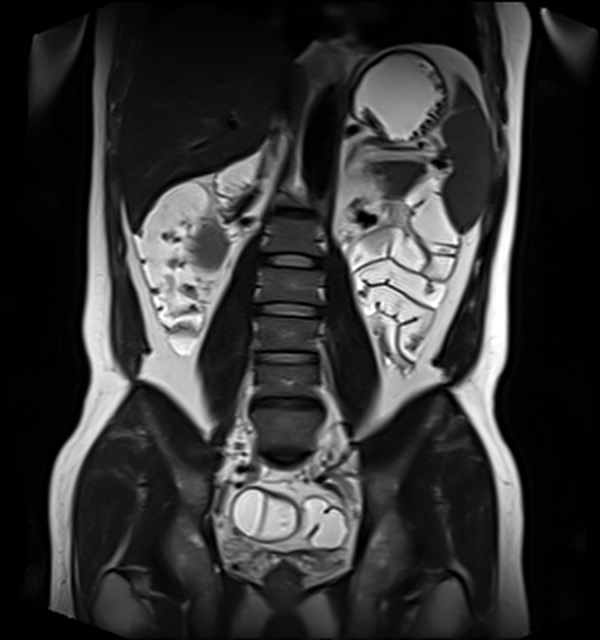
MR enterography, coronal T2-weighted HASTE.
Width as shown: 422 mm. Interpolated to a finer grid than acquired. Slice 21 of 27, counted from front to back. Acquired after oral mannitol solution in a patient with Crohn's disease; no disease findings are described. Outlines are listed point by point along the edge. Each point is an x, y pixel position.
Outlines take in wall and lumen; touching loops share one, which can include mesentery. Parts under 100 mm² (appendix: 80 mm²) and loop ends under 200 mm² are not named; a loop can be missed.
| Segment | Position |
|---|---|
| stomach | outline (398, 48) (417, 50) (431, 58) (447, 86) (443, 117) (431, 131) (411, 143) (388, 143) (373, 127) (350, 115) (350, 90) (362, 68) (380, 54) |
| duodenum | outline (254, 154) (261, 156) (259, 175) (257, 181) (231, 208) (227, 221) (237, 224) (237, 241) (228, 243) (224, 239) (224, 228) (220, 225) (214, 203) (212, 178) (224, 166) |
| small intestine | outline (382, 224) (393, 224) (400, 230) (411, 232) (427, 254) (421, 272) (425, 279) (428, 282) (443, 280) (447, 284) (445, 301) (423, 342) (421, 357) (409, 375) (402, 375) (388, 357) (378, 316) (375, 313) (366, 315) (362, 311) (348, 261) (352, 242) |
| ascending colon | outline (182, 180) (203, 182) (213, 192) (207, 221) (183, 238) (185, 261) (197, 278) (197, 297) (203, 304) (203, 327) (195, 338) (191, 353) (185, 357) (176, 355) (168, 345) (168, 334) (154, 315) (134, 251) (134, 234) (144, 214) (168, 186) |
| descending colon | outline (382, 332) (383, 332) (383, 341) (385, 342) (385, 351) (387, 352) (387, 357) (393, 362) (393, 365) (399, 370) (399, 373) (401, 375) (398, 375) (397, 373) (390, 371) (382, 363) (382, 360) (380, 359) (380, 346) (378, 345) (378, 338) (380, 337) (380, 334); outline (428, 176) (441, 182) (447, 213) (461, 234) (461, 249) (449, 283) (443, 279) (426, 279) (422, 272) (428, 254) (422, 242) (408, 229) (408, 208) (404, 198) |
| sigmoid colon | outline (248, 486) (261, 486) (285, 494) (298, 504) (312, 494) (325, 498) (347, 516) (349, 535) (345, 543) (335, 551) (324, 551) (312, 547) (301, 533) (277, 543) (260, 543) (240, 535) (230, 521) (230, 504) (234, 496) |
| rectum | outline (280, 560) (287, 560) (301, 570) (303, 581) (297, 589) (274, 591) (266, 587) (266, 572) |